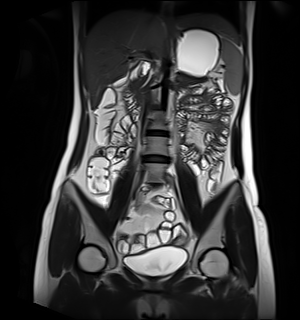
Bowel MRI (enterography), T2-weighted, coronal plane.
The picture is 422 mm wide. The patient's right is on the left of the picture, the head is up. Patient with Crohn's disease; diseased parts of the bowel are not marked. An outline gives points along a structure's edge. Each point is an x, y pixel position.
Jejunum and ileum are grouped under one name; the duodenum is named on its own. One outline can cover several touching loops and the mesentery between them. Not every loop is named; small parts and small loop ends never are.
The stomach lies at outline 189,28 202,28 209,30 215,33 220,40 220,54 218,61 214,68 203,77 198,78 189,76 179,71 176,67 173,49 174,40 183,30.
The duodenum appears in 3 parts: outline 127,85 128,85 129,89 135,94 137,101 141,105 140,116 137,123 132,120 130,115 126,111 124,102 122,99 122,91; outline 141,59 147,60 151,63 151,67 148,74 143,78 139,78 129,82 129,70; outline 178,89 185,89 186,92 181,99 179,109 175,110 174,94.
The small intestine appears in 4 parts: outline 126,114 129,115 131,120 137,126 136,136 130,144 134,148 134,151 130,155 126,164 118,174 116,176 112,176 110,171 111,162 105,155 105,146 109,143 112,137 110,129 111,130 114,125; outline 169,194 173,197 176,206 174,210 175,219 172,222 173,225 171,228 171,237 173,240 134,254 124,254 119,252 116,247 116,242 120,235 128,235 128,241 130,243 135,234 144,234 149,230 154,230 165,219 163,213 166,208 160,204 153,203 151,198 155,195 169,197; outline 143,187 146,188 147,192 142,203 149,205 151,207 147,208 145,212 140,214 135,209 135,201 138,195 138,191; outline 193,84 200,84 205,87 211,87 215,84 223,95 228,97 233,102 233,109 230,114 228,127 229,132 223,157 222,159 219,159 203,175 199,176 196,175 183,162 179,155 181,138 174,121 175,113 180,109 182,99 187,92 187,90 184,88, not counting the area inside outline 189,122 196,124 205,124 205,131 202,138 205,147 202,152 193,142 186,142 186,134 188,131.
The ascending colon occupies outline 98,148 103,149 104,155 110,162 108,177 110,187 105,204 102,204 97,200 95,196 89,191 86,184 87,162.
The transverse colon lies at outline 107,87 111,87 115,90 117,102 114,106 116,115 109,129 111,137 108,143 104,146 99,145 94,137 95,117 93,111 100,102 102,94.
Descending colon, 2 separate parts: outline 219,160 222,160 224,163 220,182 209,177 209,170; outline 215,77 220,77 221,78 222,78 223,83 224,84 225,89 226,90 226,92 225,93 222,92 220,90 219,87 215,83 215,81 214,80 214,78.
Sigmoid colon, 2 separate parts: outline 177,223 181,223 187,230 187,237 172,237 172,228; outline 209,178 219,183 217,184 213,194 209,193 206,189 206,183.